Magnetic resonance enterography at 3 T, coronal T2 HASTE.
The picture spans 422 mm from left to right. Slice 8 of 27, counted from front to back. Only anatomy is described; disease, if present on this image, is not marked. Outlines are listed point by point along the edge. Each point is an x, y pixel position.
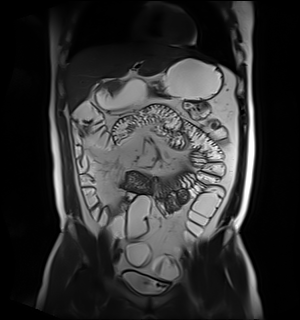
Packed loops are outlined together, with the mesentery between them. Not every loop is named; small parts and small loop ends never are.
This slice shows the stomach on both sides of the midline, the small intestine (jejunum and ileum) on both sides of the midline, the ascending colon on the patient's right, the transverse colon on both sides of the midline, the descending colon on the patient's left and the sigmoid colon on both sides of the midline.
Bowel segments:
- Stomach: outline 134,77 143,79 149,87 148,96 139,106 134,109 108,112 96,103 94,93 99,85 112,80 125,81; outline 185,57 194,57 213,63 223,73 223,85 220,91 212,98 207,100 191,101 182,100 176,97 169,97 163,93 160,84 162,75 172,63
- Small intestine (jejunum and ileum): outline 152,103 163,103 168,105 182,118 201,128 202,131 213,141 216,142 223,151 225,155 223,161 226,166 226,171 218,184 211,184 207,186 193,200 191,199 179,210 175,211 168,217 164,217 162,215 155,204 154,199 150,195 146,193 138,194 128,204 125,211 124,238 114,238 106,229 106,226 101,227 93,218 85,203 80,190 79,175 75,164 77,158 81,160 82,157 87,157 88,173 94,182 92,184 95,187 96,195 105,208 106,206 109,208 112,218 119,216 121,212 120,202 125,194 125,190 120,188 119,184 124,180 125,173 127,171 136,170 141,173 157,176 162,179 169,179 185,170 196,170 191,165 188,158 190,148 187,147 182,150 171,148 168,145 167,138 158,134 154,123 136,127 120,145 113,144 110,131 115,121 122,116 133,114 141,108
- Ascending colon: outline 80,118 84,118 87,121 88,133 85,133 83,131 83,135 78,136 80,139 80,144 83,148 82,154 77,157 75,160 73,154 71,119 78,120
- Transverse colon: outline 86,101 91,102 103,113 105,124 109,132 112,143 105,146 91,136 92,121 89,123 84,117 75,119 69,114 69,112 71,112 80,104; outline 183,101 207,101 211,106 211,113 209,117 212,119 201,127 200,124 192,119 187,112 183,109
- Descending colon: outline 211,185 223,186 225,189 225,195 213,216 203,226 201,234 196,236 185,225 187,212 198,195; outline 213,119 217,119 227,129 227,139 218,142 213,140 203,131 202,127
- Sigmoid colon: outline 140,194 146,194 149,196 152,205 150,213 147,217 149,229 138,240 143,241 150,246 152,259 165,253 174,258 179,266 180,274 173,280 159,278 151,268 150,263 143,267 134,267 126,260 125,247 128,243 128,241 125,238 126,211 129,204; outline 185,227 195,235 196,237 198,237 194,241 188,242 184,239 183,231 185,229